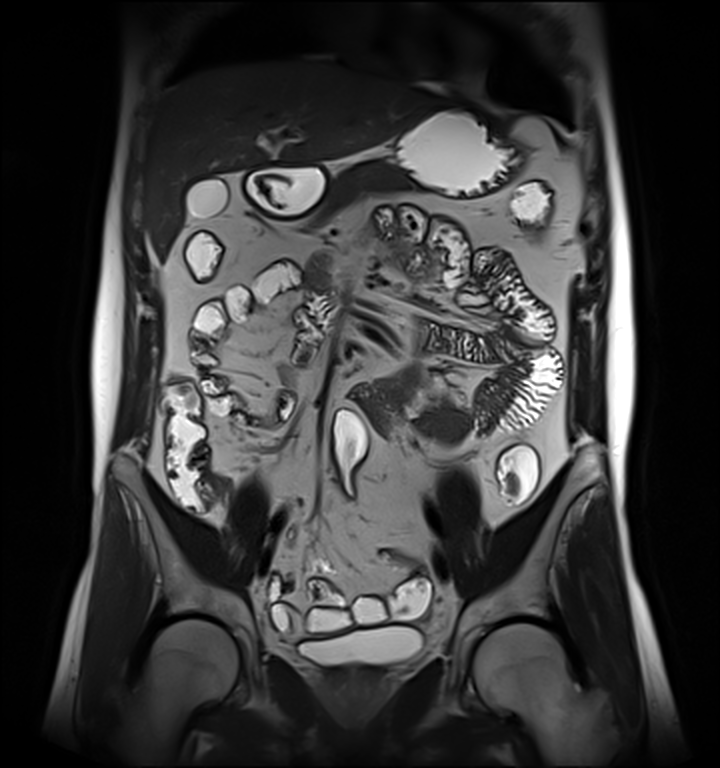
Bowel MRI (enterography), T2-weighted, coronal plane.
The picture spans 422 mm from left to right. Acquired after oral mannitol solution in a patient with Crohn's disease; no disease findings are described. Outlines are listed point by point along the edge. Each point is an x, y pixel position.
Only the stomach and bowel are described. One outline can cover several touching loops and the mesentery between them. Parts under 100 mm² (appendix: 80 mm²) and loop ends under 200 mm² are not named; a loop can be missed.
This slice shows the stomach on both sides, the small intestine (jejunum and ileum) on both sides, the cecum on the right side, the ascending colon on the right side, the transverse colon on both sides, the descending colon on the left side and the sigmoid colon.
The stomach appears in 2 parts: outline 306,164 325,166 331,179 319,205 305,217 293,221 270,219 244,199 240,184 246,172 260,166; outline 442,108 467,108 501,126 527,150 523,171 503,189 477,199 450,199 416,185 388,156 400,134.
Small intestine (jejunum and ileum), 5 separate parts: outline 314,252 327,252 331,256 329,273 337,294 339,313 305,367 294,367 290,363 294,341 290,314 302,301 301,289 278,295 243,323 230,323 227,335 215,346 219,360 217,371 229,378 231,389 245,400 248,412 256,416 273,414 276,394 282,388 291,388 297,394 293,415 277,431 248,431 234,425 227,417 212,415 206,409 204,396 196,383 196,370 188,357 186,332 194,310 204,300 219,296 234,284 249,284 262,268 278,258 291,258 303,266; outline 202,442 207,442 213,450 213,455 211,456 213,471 231,478 233,482 233,489 225,501 214,503 220,495 218,493 218,484 214,481 212,472 201,461 198,461 194,453 196,446; outline 316,558 325,558 331,564 327,577 348,602 368,592 382,596 391,592 394,584 410,575 414,564 423,564 433,582 431,609 417,621 360,625 327,635 282,635 268,619 268,576 272,572 289,576 293,589 285,599 305,612 312,605 306,580 314,573 312,564; outline 410,364 419,364 425,370 425,381 405,406 407,421 395,430 393,437 382,437 348,392 360,382 393,376; outline 402,202 417,204 430,214 455,218 476,248 499,246 507,250 527,287 551,306 557,322 553,345 563,356 565,377 557,395 529,429 492,433 489,437 468,435 455,447 444,447 412,429 410,420 438,398 445,396 456,406 467,406 476,386 494,373 494,366 426,355 418,349 418,328 424,318 478,332 486,327 486,322 460,309 435,275 410,279 402,269 410,246 403,241 382,241 374,233 370,223 374,206.
The cecum lies at outline 164,448 193,450 197,461 211,472 219,495 205,513 182,507 172,495 164,475.
Ascending colon: outline 172,374 189,376 203,396 203,421 209,435 193,449 164,447 158,386.
The transverse colon appears in 2 parts: outline 196,230 213,232 225,246 219,269 207,283 196,283 182,259 184,242; outline 532,178 535,178 535,187 527,211 516,221 508,209 508,200 516,186.
The descending colon appears in 2 parts: outline 516,442 531,444 539,452 541,481 525,503 510,505 500,495 494,464 498,454; outline 536,178 545,180 555,192 553,217 539,239 518,225 518,220 528,211.
The sigmoid colon lies at outline 338,408 355,410 365,420 371,438 369,453 355,474 355,499 348,499 340,489 330,455 330,426.